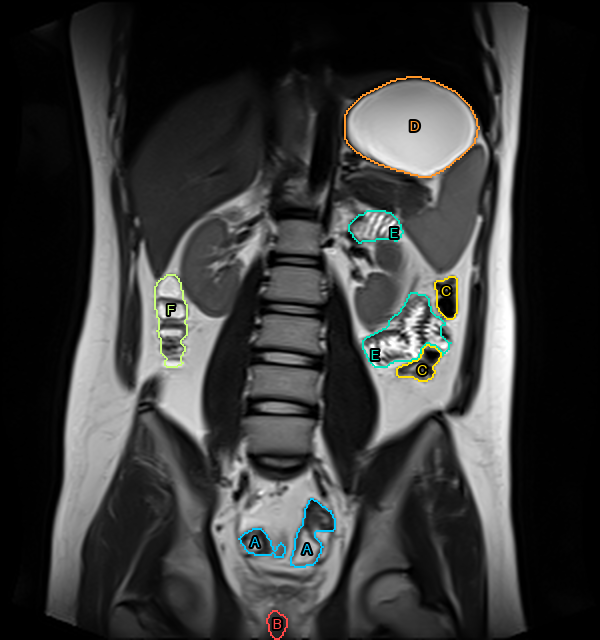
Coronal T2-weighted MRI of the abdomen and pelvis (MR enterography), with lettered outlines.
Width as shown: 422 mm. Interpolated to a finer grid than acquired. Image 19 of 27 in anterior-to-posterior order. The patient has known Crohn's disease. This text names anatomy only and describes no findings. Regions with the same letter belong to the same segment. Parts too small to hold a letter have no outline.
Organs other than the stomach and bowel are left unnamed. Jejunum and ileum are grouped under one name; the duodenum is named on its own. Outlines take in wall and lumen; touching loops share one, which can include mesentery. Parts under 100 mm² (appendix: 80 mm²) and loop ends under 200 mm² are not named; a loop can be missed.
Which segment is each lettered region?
A: sigmoid colon
B: rectum
C: descending colon
D: stomach
E: small bowel
F: ascending colon